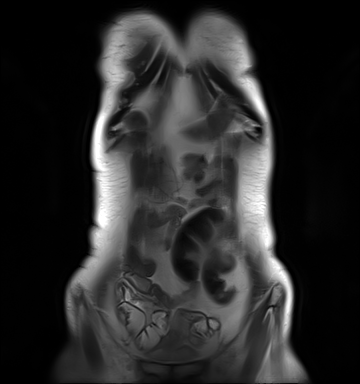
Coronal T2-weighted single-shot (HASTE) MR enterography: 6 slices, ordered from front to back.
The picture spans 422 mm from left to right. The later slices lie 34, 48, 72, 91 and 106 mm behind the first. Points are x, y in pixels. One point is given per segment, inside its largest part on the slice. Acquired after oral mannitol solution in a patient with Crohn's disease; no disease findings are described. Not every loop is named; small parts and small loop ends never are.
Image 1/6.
Stomach (208, 131), small intestine (127, 297), transverse colon (194, 163), sigmoid colon (199, 225).
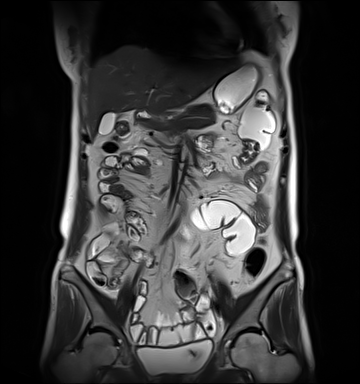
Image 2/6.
Stomach (234, 90), small intestine (107, 259), ascending colon (110, 148), transverse colon (257, 123), descending colon (252, 259), sigmoid colon (240, 234).
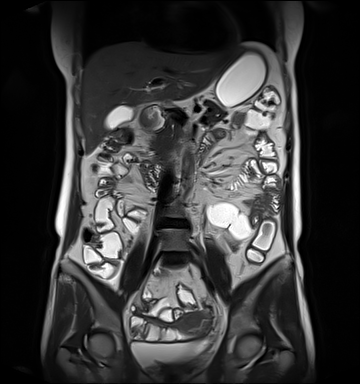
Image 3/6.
Stomach (244, 77), duodenum (207, 141), small intestine (127, 222), cecum (112, 245), ascending colon (89, 236), transverse colon (259, 117), descending colon (264, 238), sigmoid colon (224, 215).
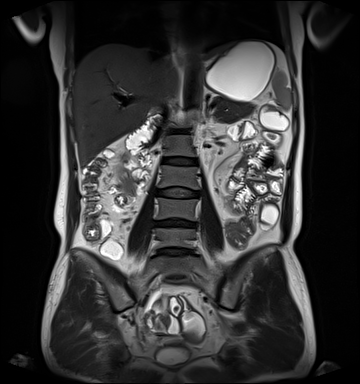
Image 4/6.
Stomach (241, 74), duodenum (136, 143), small intestine (249, 128), ascending colon (98, 227), descending colon (273, 122), sigmoid colon (189, 315), rectum (171, 356).
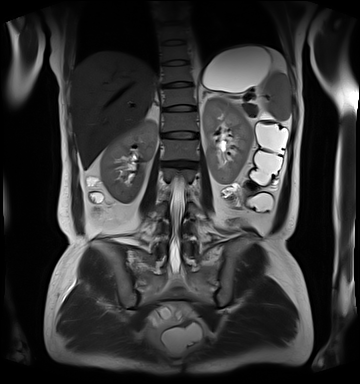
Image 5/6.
Stomach (235, 70), small intestine (230, 193), ascending colon (95, 197), descending colon (272, 137), rectum (176, 340).
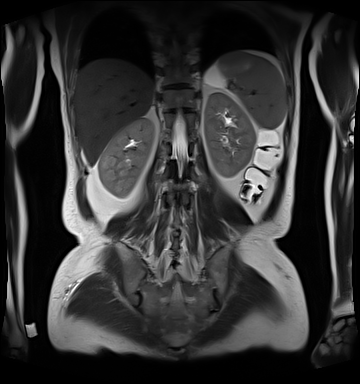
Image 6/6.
Stomach (214, 77), descending colon (256, 178).
Course from stomach to rectum: stomach on images 1, 2, 3, 4, 5 and 6; duodenum on images 3 and 4; small intestine on images 1, 2, 3, 4 and 5; cecum on image 3; ascending colon on images 2, 3, 4 and 5; transverse colon on images 1, 2 and 3; descending colon on images 2, 3, 4, 5 and 6; sigmoid colon on images 1, 2, 3 and 4; rectum on images 4 and 5.